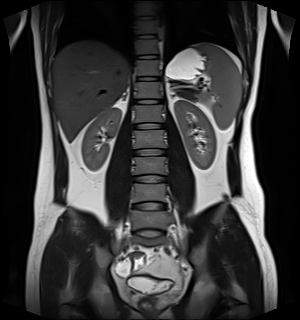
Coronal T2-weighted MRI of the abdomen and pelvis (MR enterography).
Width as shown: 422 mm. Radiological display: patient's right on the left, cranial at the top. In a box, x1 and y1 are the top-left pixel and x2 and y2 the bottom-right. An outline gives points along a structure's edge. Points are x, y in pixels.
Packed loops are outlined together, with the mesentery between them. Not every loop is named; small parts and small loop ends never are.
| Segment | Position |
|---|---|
| stomach | box x1=164 y1=47 x2=206 y2=80 |
| small intestine (jejunum and ileum) | box x1=114 y1=251 x2=146 y2=278 |
| sigmoid colon | box x1=126 y1=273 x2=175 y2=295 |
| rectum | box x1=137 y1=296 x2=156 y2=314 |